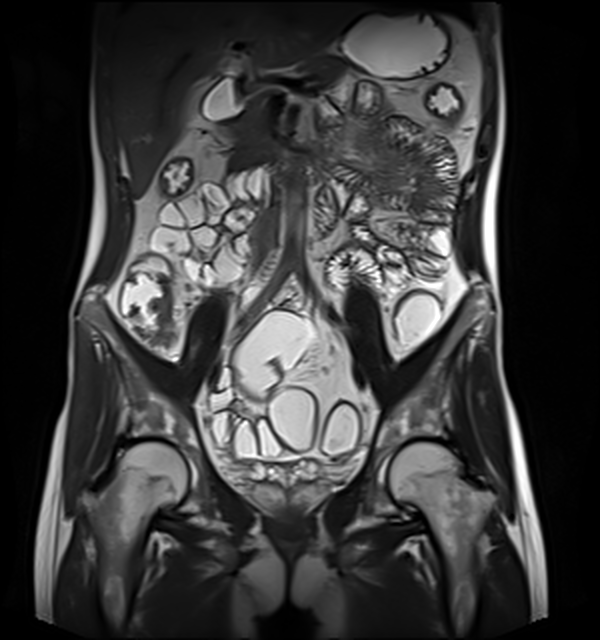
Coronal T2-weighted MRI of the abdomen and pelvis (MR enterography).
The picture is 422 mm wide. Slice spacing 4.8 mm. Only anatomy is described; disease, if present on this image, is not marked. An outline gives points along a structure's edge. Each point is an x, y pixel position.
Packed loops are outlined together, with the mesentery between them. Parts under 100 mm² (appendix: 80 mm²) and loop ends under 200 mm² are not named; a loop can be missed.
This slice shows the stomach on the left side, the duodenum on both sides, the small intestine on both sides, the cecum on the right side, the ascending colon on the right side, the transverse colon on the left side, the descending colon on the left side and the sigmoid colon on both sides.
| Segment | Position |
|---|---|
| stomach | outline 368,12 425,12 435,16 451,34 451,53 447,61 437,71 407,81 388,81 360,71 342,55 338,42 342,34 |
| duodenum | outline 224,78 233,78 233,85 237,88 237,103 241,104 241,109 229,119 208,121 198,113 198,104 206,92; outline 326,98 347,118 343,137 335,140 327,163 322,163 317,171 312,171 305,165 300,165 293,171 282,171 273,184 273,203 265,209 258,209 249,203 234,205 222,183 226,174 260,164 273,166 276,162 291,162 296,158 320,159 324,149 324,140 320,133 320,106 |
| small intestine | outline 204,182 223,184 234,206 249,204 259,210 249,226 251,255 241,279 209,289 196,287 175,255 152,251 148,245 152,230 160,225 160,206 189,196; outline 166,282 169,282 173,296 171,303 177,328 177,341 171,349 164,349 158,341 162,326 160,316 154,309 154,300 162,299; outline 222,362 231,366 235,376 235,387 241,396 237,409 252,422 256,421 256,416 265,418 267,427 277,438 281,453 271,457 236,457 231,447 220,449 214,443 208,429 208,392; outline 266,266 273,266 273,269 263,293 242,313 236,307 238,294 252,280 259,278; outline 290,276 293,276 297,287 311,304 309,315 277,307 266,309 270,296; outline 362,78 373,80 383,88 385,101 394,114 411,118 428,132 443,134 457,154 457,207 451,224 451,253 437,289 412,283 388,299 357,275 341,293 332,289 324,279 328,256 352,239 346,225 350,214 346,211 329,228 327,235 320,237 316,233 314,217 314,210 318,209 316,190 324,183 330,164 352,159 354,138 360,131 360,122 347,111 338,109 326,94 338,82, not counting the area inside outline 374,206 401,214 389,224 383,235 378,235 368,223 368,216 |
| cecum | outline 152,306 159,316 161,326 157,334 159,345 155,347 136,335 124,319 126,312 |
| ascending colon | outline 150,250 163,254 173,264 173,281 163,284 161,299 154,299 151,307 126,311 120,317 118,290 126,268 138,254; outline 178,152 193,158 193,183 185,195 164,201 156,189 158,172 164,162 |
| transverse colon | outline 436,82 453,84 463,96 465,107 455,123 446,123 430,115 424,107 424,92 |
| descending colon | outline 418,288 441,298 441,319 427,337 411,345 402,345 392,333 394,306 406,292 |
| sigmoid colon | outline 270,308 309,316 317,326 315,343 283,378 290,386 307,388 319,404 315,445 305,453 292,453 280,445 266,418 262,417 264,404 240,391 238,372 228,359 230,348 240,334; outline 338,400 347,400 359,410 363,433 353,453 330,459 320,453 318,442 324,418 |